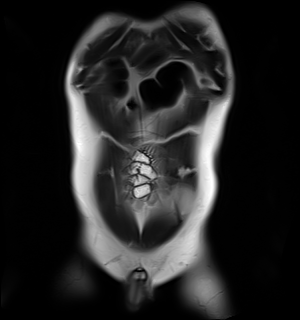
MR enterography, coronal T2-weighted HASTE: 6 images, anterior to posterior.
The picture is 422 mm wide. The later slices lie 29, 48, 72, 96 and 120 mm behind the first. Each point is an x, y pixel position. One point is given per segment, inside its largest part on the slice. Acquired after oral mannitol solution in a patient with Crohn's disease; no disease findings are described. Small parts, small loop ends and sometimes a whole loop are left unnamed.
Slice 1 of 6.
Stomach (158, 56), small intestine (jejunum and ileum) (147, 171), transverse colon (164, 88).
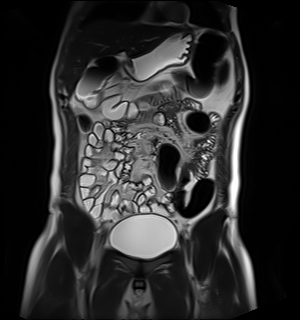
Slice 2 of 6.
Stomach (174, 51), small intestine (jejunum and ileum) (115, 199), ascending colon (87, 91), transverse colon (211, 47), descending colon (223, 73), sigmoid colon (168, 155).
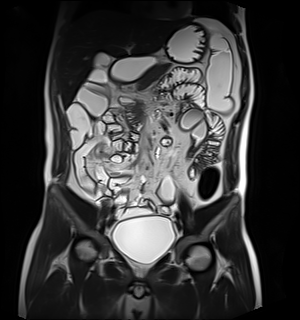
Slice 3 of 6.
Stomach (189, 45), small intestine (jejunum and ileum) (123, 199), cecum (77, 138), ascending colon (91, 100), transverse colon (219, 42), descending colon (219, 74), sigmoid colon (194, 120).
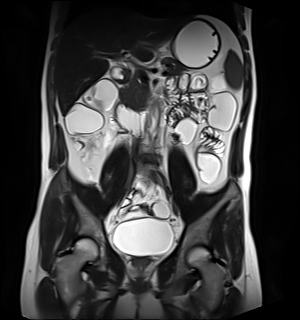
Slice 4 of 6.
Stomach (197, 44), duodenum (137, 122), small intestine (jejunum and ileum) (198, 86), cecum (78, 144), ascending colon (84, 117), descending colon (223, 105), sigmoid colon (208, 165).
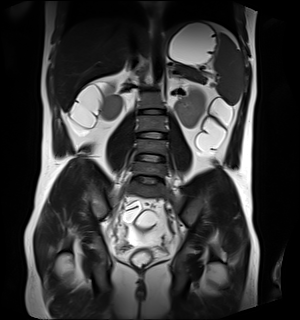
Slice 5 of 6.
Stomach (194, 45), small intestine (jejunum and ileum) (126, 214), ascending colon (84, 114), descending colon (213, 129), sigmoid colon (147, 220), rectum (142, 258).
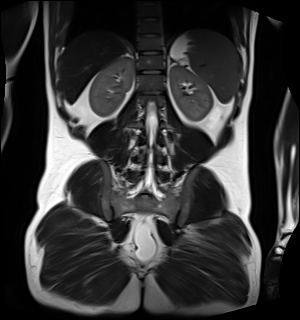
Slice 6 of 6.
Stomach (179, 53), descending colon (217, 115), rectum (145, 250).
Course from stomach to rectum: stomach (slices 1, 2, 3, 4, 5 and 6); duodenum (slice 4); small intestine (jejunum and ileum) (slices 1, 2, 3, 4 and 5); cecum (slices 3 and 4); ascending colon (slices 2, 3, 4 and 5); transverse colon (slices 1, 2 and 3); descending colon (slices 2, 3, 4, 5 and 6); sigmoid colon (slices 2, 3, 4 and 5); rectum (slices 5 and 6).